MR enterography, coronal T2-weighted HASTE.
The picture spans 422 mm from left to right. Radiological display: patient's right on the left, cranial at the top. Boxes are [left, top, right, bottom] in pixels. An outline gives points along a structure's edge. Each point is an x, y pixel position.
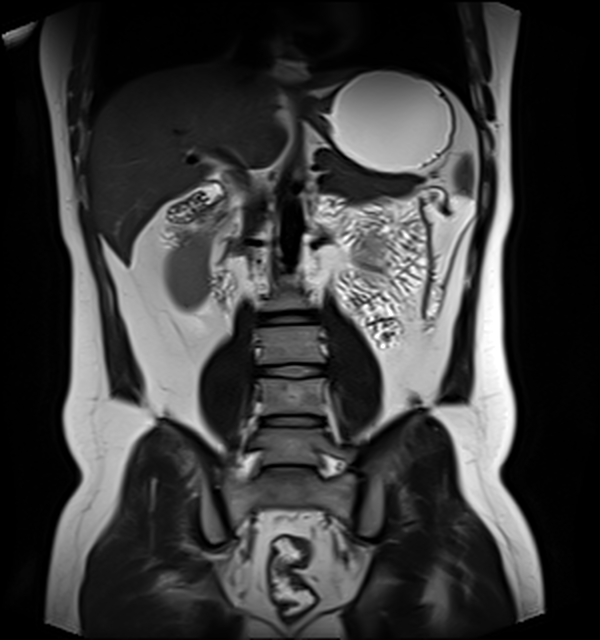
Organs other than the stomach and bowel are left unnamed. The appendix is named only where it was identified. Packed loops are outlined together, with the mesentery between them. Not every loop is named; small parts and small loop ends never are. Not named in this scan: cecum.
Seen on this image: the stomach on the patient's left, the duodenum on the patient's right, the small bowel on the patient's left, the transverse colon on the patient's left, the descending colon on the patient's left, the sigmoid colon and the rectum.
The stomach lies at box [322, 68, 455, 173].
The duodenum appears in 2 parts: outline 206,180 219,180 227,190 227,199 205,215 184,225 179,230 179,245 175,249 168,249 158,239 162,228 168,225 168,206 189,196; box [210, 262, 235, 307].
Small bowel: outline 324,194 341,194 349,200 352,208 382,200 396,204 411,200 419,208 419,215 427,228 427,275 417,291 401,304 397,317 403,333 397,345 389,349 380,349 374,343 360,323 358,314 348,309 336,293 336,280 348,268 373,274 382,265 384,242 368,235 355,249 338,245 340,228 316,223 316,200.
The transverse colon lies at outline 426,186 441,186 447,192 447,205 443,209 436,209 427,201 414,203 410,199 416,190.
The descending colon is seen at outline 444,188 448,192 469,192 477,200 477,213 459,242 435,329 424,333 420,300 428,275 428,228 418,204 427,202 436,210 443,210 448,205 448,192.
The sigmoid colon lies at outline 278,534 307,538 311,542 311,551 294,555 279,549 270,549 270,540.
The rectum is seen at box [266, 550, 319, 625].